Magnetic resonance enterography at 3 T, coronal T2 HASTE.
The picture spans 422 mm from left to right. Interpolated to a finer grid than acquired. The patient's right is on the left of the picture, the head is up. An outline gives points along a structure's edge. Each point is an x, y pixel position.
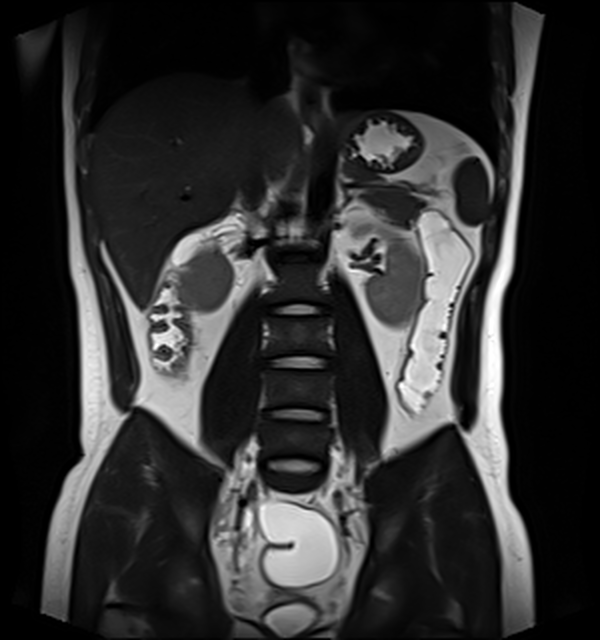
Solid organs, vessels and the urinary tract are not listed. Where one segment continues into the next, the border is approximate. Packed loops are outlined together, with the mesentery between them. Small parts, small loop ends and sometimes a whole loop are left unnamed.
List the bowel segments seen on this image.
The slice passes through the stomach on the left side, the duodenum on the right side, the ascending colon on the right side, the descending colon on the left side, the sigmoid colon and the rectum.
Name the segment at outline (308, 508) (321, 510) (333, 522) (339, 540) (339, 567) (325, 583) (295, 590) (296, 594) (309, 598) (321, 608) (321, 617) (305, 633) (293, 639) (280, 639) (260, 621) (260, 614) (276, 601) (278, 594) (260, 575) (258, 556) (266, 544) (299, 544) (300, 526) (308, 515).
Rectum.
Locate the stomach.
Outline (382, 112) (407, 118) (425, 138) (421, 157) (397, 173) (378, 173) (346, 159) (348, 136) (366, 116).
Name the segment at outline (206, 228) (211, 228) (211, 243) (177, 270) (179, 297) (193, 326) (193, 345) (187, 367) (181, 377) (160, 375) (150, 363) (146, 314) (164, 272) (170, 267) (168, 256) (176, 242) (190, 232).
Ascending colon.
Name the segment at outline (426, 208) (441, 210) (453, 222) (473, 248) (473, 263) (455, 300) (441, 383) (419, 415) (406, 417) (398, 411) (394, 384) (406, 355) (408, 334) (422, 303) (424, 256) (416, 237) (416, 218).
Descending colon.
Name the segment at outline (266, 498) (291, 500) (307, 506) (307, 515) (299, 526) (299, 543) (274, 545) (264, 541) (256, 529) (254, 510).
Sigmoid colon.